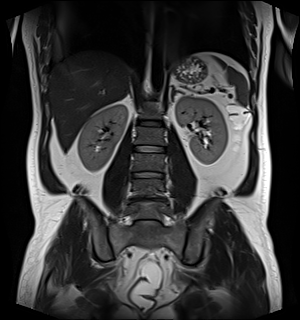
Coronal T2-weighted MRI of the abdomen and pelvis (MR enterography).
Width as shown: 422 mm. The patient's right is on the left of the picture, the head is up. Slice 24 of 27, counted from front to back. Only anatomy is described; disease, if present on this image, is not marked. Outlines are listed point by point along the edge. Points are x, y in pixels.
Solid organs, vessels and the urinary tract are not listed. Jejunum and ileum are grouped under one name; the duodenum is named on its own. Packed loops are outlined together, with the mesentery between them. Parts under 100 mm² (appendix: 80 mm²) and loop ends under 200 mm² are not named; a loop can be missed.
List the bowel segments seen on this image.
This slice shows the stomach on the patient's left, the descending colon on the patient's left and the rectum.
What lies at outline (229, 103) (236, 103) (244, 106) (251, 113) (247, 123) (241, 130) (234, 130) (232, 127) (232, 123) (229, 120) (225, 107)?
Descending colon.
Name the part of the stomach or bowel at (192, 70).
Stomach.
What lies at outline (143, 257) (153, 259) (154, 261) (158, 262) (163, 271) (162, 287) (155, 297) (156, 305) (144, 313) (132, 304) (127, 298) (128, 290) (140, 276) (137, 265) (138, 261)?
Rectum.